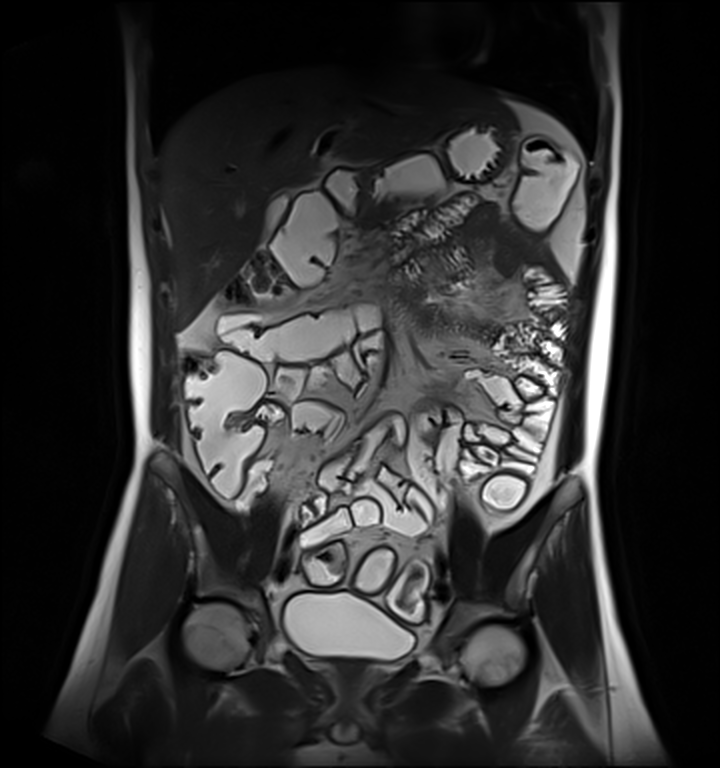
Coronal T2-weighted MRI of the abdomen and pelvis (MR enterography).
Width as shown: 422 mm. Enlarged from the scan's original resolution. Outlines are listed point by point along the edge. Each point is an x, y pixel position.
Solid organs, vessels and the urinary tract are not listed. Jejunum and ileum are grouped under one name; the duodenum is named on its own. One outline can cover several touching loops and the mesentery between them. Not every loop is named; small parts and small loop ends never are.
The slice passes through the stomach, the duodenum, the small bowel on both sides of the midline, the cecum on the patient's right, the ascending colon on the patient's right, the transverse colon on both sides of the midline, the descending colon on the patient's left and the sigmoid colon on both sides of the midline.
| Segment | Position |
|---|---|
| stomach | outline 476,120 493,122 513,138 511,161 493,181 485,185 454,181 443,195 429,201 392,199 378,203 370,197 372,178 382,164 416,150 439,154 452,132 |
| duodenum | outline 336,166 353,166 361,170 359,205 345,221 320,189 322,178; outline 422,208 433,210 435,215 417,222 407,236 405,247 392,247 390,230 394,220 406,212 |
| small bowel | outline 262,454 271,454 275,458 269,474 269,487 247,513 238,513 230,500 242,493 250,462; outline 382,326 389,336 385,367 369,380 363,393 356,395 330,379 313,394 339,406 347,416 333,441 307,433 296,435 287,427 266,427 250,415 268,393 274,366 307,368 319,364; outline 462,190 473,190 497,202 506,222 532,236 545,238 569,280 569,335 561,393 537,469 531,477 513,469 496,469 477,481 458,483 447,509 421,537 402,537 376,525 356,527 339,537 298,547 290,516 300,502 314,493 316,470 382,414 397,410 409,416 422,400 431,398 455,404 468,420 498,421 488,396 464,374 470,368 498,372 504,368 483,343 464,335 458,324 470,318 502,324 523,320 528,308 520,282 498,279 494,268 484,265 475,272 469,289 437,298 441,310 441,321 437,323 430,323 413,311 396,309 392,303 390,258 406,249 408,236 418,222 436,215 430,204, excluding the area inside outline 384,444 389,444 401,452 407,470 405,475 385,461 378,461 374,465 374,456 |
| cecum | outline 244,416 259,420 267,428 267,435 245,468 241,493 235,499 224,499 200,471 190,443 190,430 237,428 |
| ascending colon | outline 218,346 263,364 269,376 267,391 255,409 237,422 237,427 188,431 180,393 182,356 |
| transverse colon | outline 310,188 319,188 329,198 343,222 339,249 325,279 302,291 273,319 277,322 298,312 375,302 381,308 383,323 319,363 307,367 266,365 218,343 214,335 218,302 242,262 266,247 292,194; outline 532,134 549,138 555,145 550,145 545,155 535,163 518,167 520,142 |
| descending colon | outline 498,470 513,470 531,478 531,489 515,511 486,511 480,505 478,490 482,482; outline 556,144 579,156 581,173 553,229 545,235 534,235 516,225 508,209 508,198 520,166 535,164 |
| sigmoid colon | outline 334,538 341,538 347,544 348,578 358,558 376,544 389,544 395,548 399,558 398,570 410,558 423,558 429,562 433,570 429,621 423,625 408,625 388,611 381,595 366,597 354,593 347,585 335,589 316,589 306,585 298,573 300,552 |